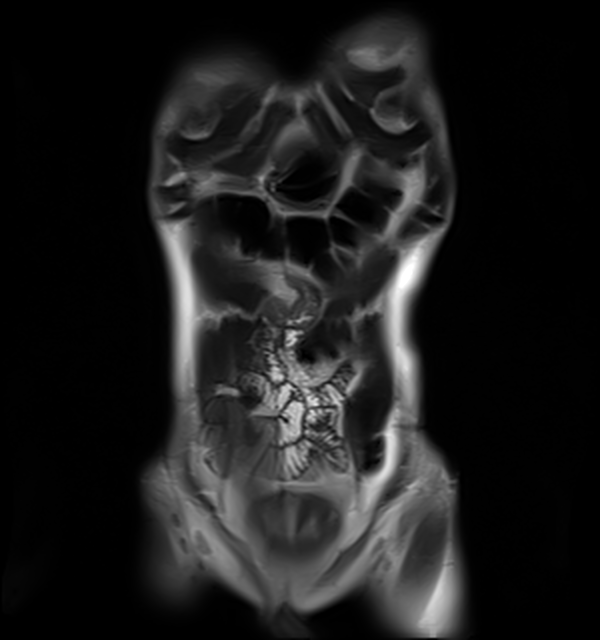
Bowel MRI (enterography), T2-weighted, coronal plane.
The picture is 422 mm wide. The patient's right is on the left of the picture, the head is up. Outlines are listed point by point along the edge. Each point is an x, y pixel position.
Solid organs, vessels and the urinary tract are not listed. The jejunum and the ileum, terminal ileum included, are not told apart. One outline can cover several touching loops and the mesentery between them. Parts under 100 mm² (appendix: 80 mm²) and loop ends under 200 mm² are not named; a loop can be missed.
Seen on this image: the stomach, the small bowel on both sides of the midline, the transverse colon on both sides of the midline and the sigmoid colon.
The stomach occupies outline 314,146 331,146 343,156 341,181 333,199 321,209 292,209 278,203 264,189 264,178 268,172 287,166 304,150.
The small bowel occupies outline 288,276 309,282 317,288 321,298 311,326 313,329 297,346 297,359 302,364 311,364 313,381 319,384 327,380 344,360 351,360 355,368 351,382 353,391 341,414 341,431 349,465 341,473 326,467 311,481 278,481 264,477 256,466 270,447 272,436 262,427 257,434 259,443 242,453 241,459 234,459 227,475 216,475 204,463 206,448 198,441 204,423 202,396 206,393 200,377 200,332 206,326 217,328 222,318 241,318 251,326 247,347 253,348 256,320 262,304 272,296 286,304 293,304 298,297 298,292 286,281, excluding the area inside outline 218,380 225,380 231,384 237,390 237,397 226,397 214,393 218,387 and outline 258,406 263,406 266,410 269,410 271,415 256,413 253,417 250,417 247,413 242,413 244,410 253,410.
The transverse colon is seen at outline 364,156 377,158 401,178 403,199 389,212 383,231 362,231 355,249 333,246 337,273 329,281 289,261 268,261 244,255 238,242 210,225 202,211 202,202 206,198 220,192 233,192 259,196 274,216 327,218 344,190 352,185 356,166.
Sigmoid colon: outline 370,316 381,318 389,370 389,409 379,432 387,450 385,465 375,475 364,475 356,467 352,444 344,429 344,408 370,369 372,360 350,357 338,345 337,357 302,363 298,359 298,346 324,322 349,324.